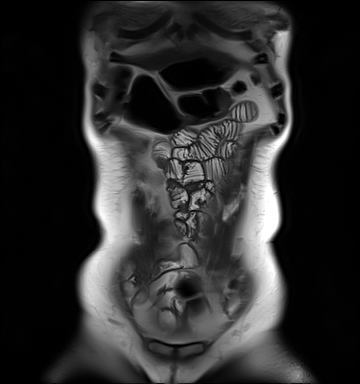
Coronal T2-weighted single-shot (HASTE) MR enterography: 5 images, anterior to posterior.
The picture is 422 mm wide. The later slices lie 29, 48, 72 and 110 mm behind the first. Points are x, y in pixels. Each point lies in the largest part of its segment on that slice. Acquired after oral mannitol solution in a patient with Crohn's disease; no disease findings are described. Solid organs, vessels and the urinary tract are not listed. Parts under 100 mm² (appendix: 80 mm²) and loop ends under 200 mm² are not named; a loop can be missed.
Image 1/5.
Stomach (194, 72), small bowel (197, 165), transverse colon (145, 105), sigmoid colon (189, 286).
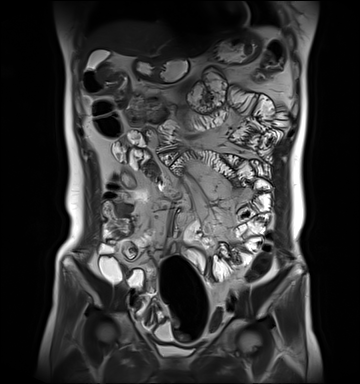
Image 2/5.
Stomach (242, 47), small bowel (266, 200), cecum (115, 226), ascending colon (107, 122), transverse colon (138, 109), sigmoid colon (182, 289).
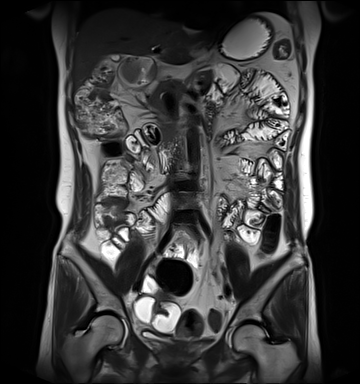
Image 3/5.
Stomach (249, 38), duodenum (139, 71), small bowel (278, 183), cecum (111, 251), ascending colon (99, 116), descending colon (282, 49), sigmoid colon (176, 277).
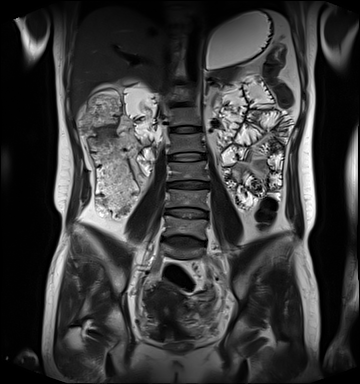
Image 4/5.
Stomach (240, 39), duodenum (140, 104), small bowel (250, 202), ascending colon (116, 190), descending colon (276, 60), sigmoid colon (177, 276), rectum (172, 346).
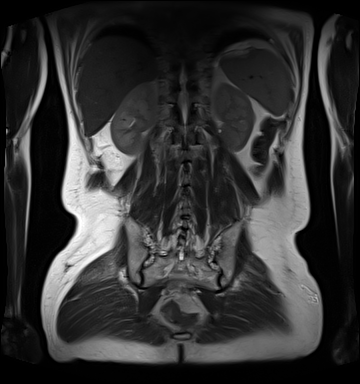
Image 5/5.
Stomach (236, 47), ascending colon (110, 159), descending colon (259, 153), rectum (171, 311).
Course from stomach to rectum: stomach (images 1, 2, 3, 4 and 5); duodenum (images 3 and 4); small bowel (images 1, 2, 3 and 4); cecum (images 2 and 3); ascending colon (images 2, 3, 4 and 5); transverse colon (images 1 and 2); descending colon (images 3, 4 and 5); sigmoid colon (images 1, 2, 3 and 4); rectum (images 4 and 5).